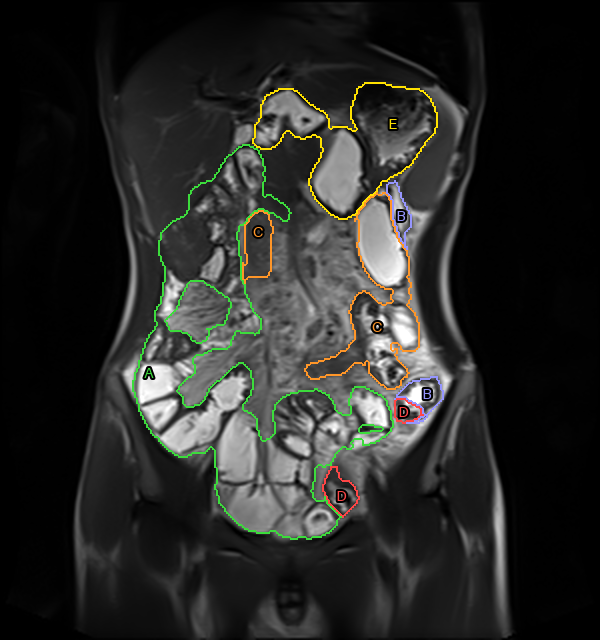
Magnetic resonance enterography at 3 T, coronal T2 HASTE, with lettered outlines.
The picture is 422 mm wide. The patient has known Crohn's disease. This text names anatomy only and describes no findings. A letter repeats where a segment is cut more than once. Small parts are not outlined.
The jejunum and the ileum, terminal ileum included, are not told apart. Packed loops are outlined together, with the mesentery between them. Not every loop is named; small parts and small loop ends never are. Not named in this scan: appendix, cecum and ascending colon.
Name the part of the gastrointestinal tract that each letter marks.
A: small bowel
B: descending colon
C: transverse colon
D: sigmoid colon
E: stomach